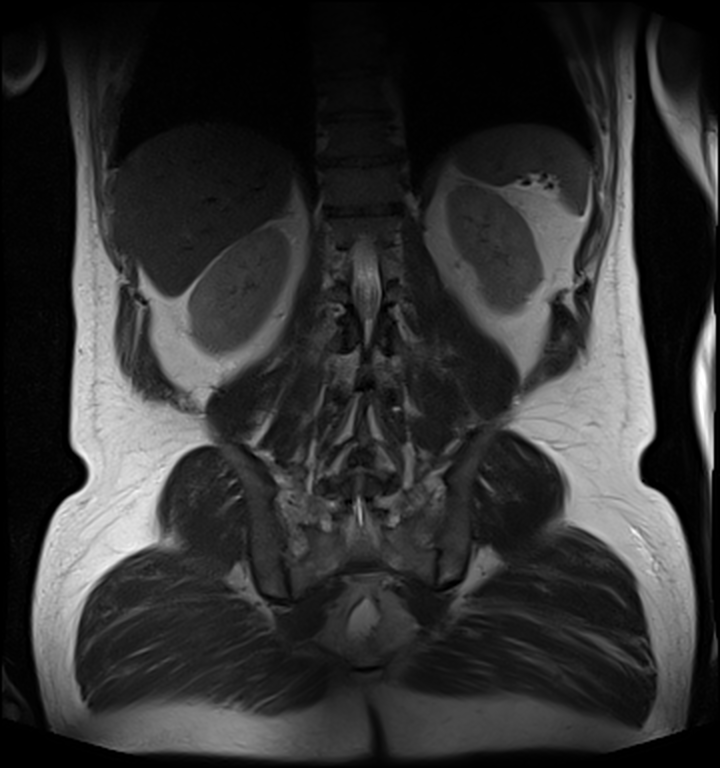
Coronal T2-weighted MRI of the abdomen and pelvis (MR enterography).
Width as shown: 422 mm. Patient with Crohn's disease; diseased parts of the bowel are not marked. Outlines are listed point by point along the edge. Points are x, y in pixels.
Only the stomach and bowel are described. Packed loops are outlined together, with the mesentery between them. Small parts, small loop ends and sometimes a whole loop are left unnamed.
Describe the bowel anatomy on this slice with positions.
The rectum lies at outline 366,594 375,594 381,600 385,623 377,637 361,653 356,653 344,637 344,624 354,602.